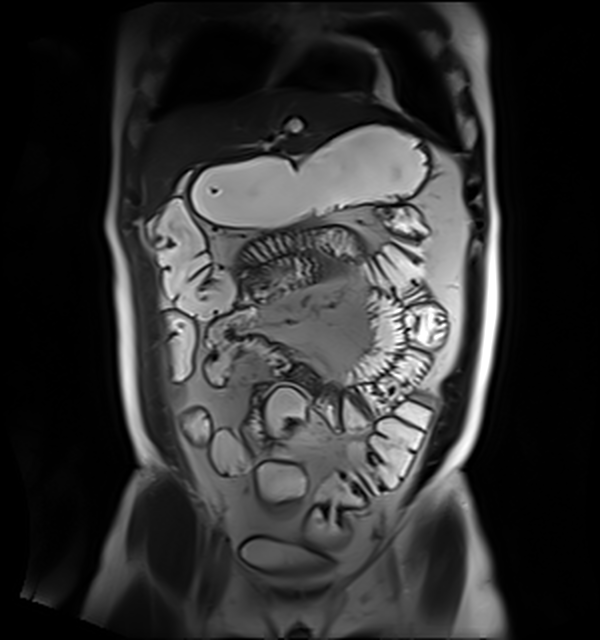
MR enterography, coronal T2-weighted HASTE.
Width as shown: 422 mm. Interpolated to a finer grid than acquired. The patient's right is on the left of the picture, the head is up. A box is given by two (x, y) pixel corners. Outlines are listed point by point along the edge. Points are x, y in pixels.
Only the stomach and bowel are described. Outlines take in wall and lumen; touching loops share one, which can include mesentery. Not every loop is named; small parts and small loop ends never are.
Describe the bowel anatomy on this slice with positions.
The stomach lies at box (186, 122)-(433, 231).
The jejunum/ileum lies at outline (300, 222) (310, 226) (345, 224) (357, 230) (367, 242) (369, 257) (361, 269) (350, 267) (315, 285) (276, 293) (259, 306) (254, 332) (285, 344) (296, 360) (309, 364) (326, 382) (343, 384) (346, 372) (372, 343) (368, 314) (364, 309) (370, 287) (368, 280) (386, 288) (403, 288) (423, 276) (433, 297) (447, 310) (449, 335) (445, 345) (433, 354) (435, 361) (415, 393) (400, 401) (393, 413) (378, 417) (369, 429) (361, 433) (332, 433) (312, 409) (312, 400) (301, 387) (289, 381) (274, 381) (261, 406) (269, 445) (257, 458) (257, 465) (251, 473) (220, 477) (212, 469) (206, 450) (190, 445) (182, 435) (178, 423) (180, 412) (190, 406) (203, 406) (211, 414) (216, 428) (237, 428) (248, 413) (252, 386) (256, 382) (271, 380) (272, 376) (263, 357) (244, 353) (233, 360) (225, 387) (216, 389) (208, 385) (202, 375) (202, 362) (208, 353) (202, 343) (202, 323) (195, 350) (195, 371) (185, 383) (174, 385) (168, 375) (162, 308) (179, 308) (184, 318) (200, 322) (227, 312) (236, 297) (236, 278) (232, 268) (238, 250) (264, 232) (281, 230).
The transverse colon appears in 2 parts: outline (174, 194) (187, 202) (191, 215) (207, 234) (213, 261) (231, 268) (235, 278) (235, 297) (227, 311) (220, 311) (205, 321) (188, 319) (179, 307) (170, 305) (162, 291) (160, 270) (154, 261) (154, 250) (160, 248) (146, 235) (148, 220) (165, 208); box (362, 202)-(431, 287).
The descending colon lies at outline (414, 394) (433, 408) (433, 421) (425, 428) (425, 439) (415, 454) (413, 465) (403, 474) (403, 483) (396, 485) (388, 472) (370, 457) (368, 452) (372, 448) (368, 445) (368, 436) (374, 431) (374, 422) (378, 418) (399, 416) (399, 413) (394, 413) (394, 408).
The sigmoid colon lies in 2 separate regions: box (252, 384)-(309, 517); outline (354, 438) (365, 438) (369, 457) (399, 487) (372, 497) (365, 509) (347, 512) (353, 535) (343, 549) (314, 551) (302, 539) (302, 520) (306, 512) (320, 501) (318, 486) (322, 480) (342, 467) (344, 448).